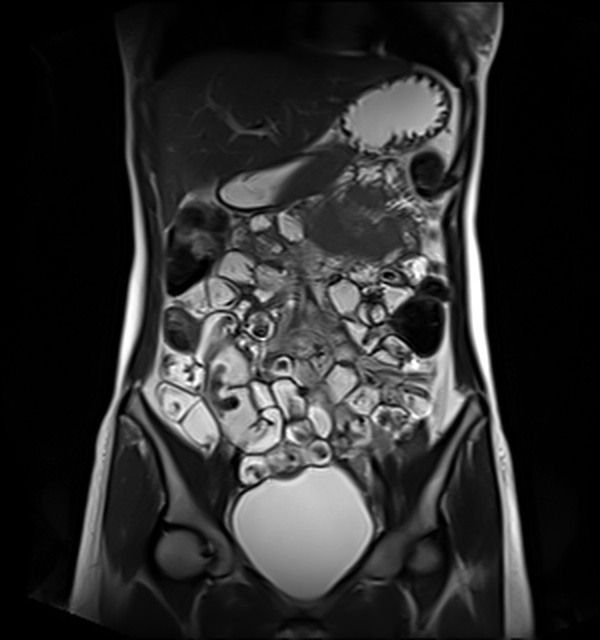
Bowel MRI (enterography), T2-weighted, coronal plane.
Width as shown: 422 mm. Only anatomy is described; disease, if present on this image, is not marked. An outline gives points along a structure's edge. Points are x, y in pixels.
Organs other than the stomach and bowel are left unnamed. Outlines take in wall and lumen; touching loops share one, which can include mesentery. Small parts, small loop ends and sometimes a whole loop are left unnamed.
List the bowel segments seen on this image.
This slice shows the stomach on both sides, the jejunum/ileum on both sides, the cecum on the right side, the ascending colon on the right side, the transverse colon on the left side, the descending colon on the left side and the sigmoid colon on the left side.
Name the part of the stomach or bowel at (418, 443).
Sigmoid colon.
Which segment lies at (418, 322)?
Transverse colon.
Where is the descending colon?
Outline 418,152 441,154 445,160 445,173 432,175 427,181 418,179 412,183 408,162.
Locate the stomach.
Outline 300,152 313,152 315,157 299,168 279,194 273,207 255,211 234,211 216,199 216,186 220,180 240,170 281,166 288,158 293,158; outline 410,68 433,74 449,90 451,113 445,127 435,137 401,153 366,155 350,149 340,131 340,114 344,106 362,88.
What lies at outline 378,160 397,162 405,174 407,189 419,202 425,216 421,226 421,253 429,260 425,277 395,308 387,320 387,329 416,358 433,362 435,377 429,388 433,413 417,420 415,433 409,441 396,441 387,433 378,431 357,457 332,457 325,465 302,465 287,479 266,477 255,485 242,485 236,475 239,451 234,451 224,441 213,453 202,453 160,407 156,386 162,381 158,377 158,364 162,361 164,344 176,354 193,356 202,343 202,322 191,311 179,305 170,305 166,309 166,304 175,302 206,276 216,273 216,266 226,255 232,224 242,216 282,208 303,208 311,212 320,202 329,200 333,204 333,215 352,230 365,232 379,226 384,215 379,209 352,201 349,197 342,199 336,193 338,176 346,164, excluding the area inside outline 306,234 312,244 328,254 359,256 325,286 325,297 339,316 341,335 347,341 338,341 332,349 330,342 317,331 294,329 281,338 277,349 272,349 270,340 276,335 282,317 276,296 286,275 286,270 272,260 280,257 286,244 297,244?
Jejunum/ileum.